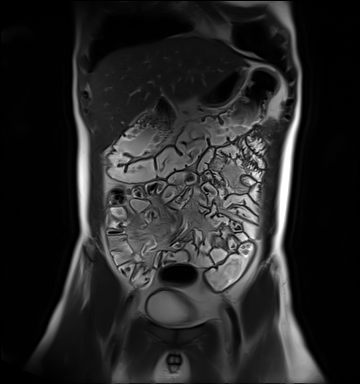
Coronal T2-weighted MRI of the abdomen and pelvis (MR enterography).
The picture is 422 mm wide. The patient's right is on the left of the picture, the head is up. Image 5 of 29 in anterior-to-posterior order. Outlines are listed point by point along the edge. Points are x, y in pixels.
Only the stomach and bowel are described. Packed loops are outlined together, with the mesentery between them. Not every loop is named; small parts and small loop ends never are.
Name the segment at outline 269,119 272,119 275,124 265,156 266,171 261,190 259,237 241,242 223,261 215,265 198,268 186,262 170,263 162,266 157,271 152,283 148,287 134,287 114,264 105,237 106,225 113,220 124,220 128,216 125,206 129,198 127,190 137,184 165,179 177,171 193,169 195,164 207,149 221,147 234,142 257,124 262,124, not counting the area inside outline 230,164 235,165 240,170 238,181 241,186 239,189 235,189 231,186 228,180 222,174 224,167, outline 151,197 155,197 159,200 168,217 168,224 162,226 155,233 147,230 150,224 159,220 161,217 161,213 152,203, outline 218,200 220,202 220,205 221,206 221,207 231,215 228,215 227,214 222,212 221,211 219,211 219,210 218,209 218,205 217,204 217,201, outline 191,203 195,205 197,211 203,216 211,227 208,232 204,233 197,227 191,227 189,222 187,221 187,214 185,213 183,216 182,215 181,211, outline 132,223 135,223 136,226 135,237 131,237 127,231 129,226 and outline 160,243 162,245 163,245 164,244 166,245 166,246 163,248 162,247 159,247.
Small intestine.
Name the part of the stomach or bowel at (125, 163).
Transverse colon.
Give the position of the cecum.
Outline 123,206 125,207 127,212 126,218 113,219 108,224 106,224 105,220 107,210 112,207.
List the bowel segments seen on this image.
The slice passes through the stomach on the left side, the small intestine on both sides, the cecum on the right side, the ascending colon on the right side, the transverse colon on both sides, the descending colon on the left side and the sigmoid colon.